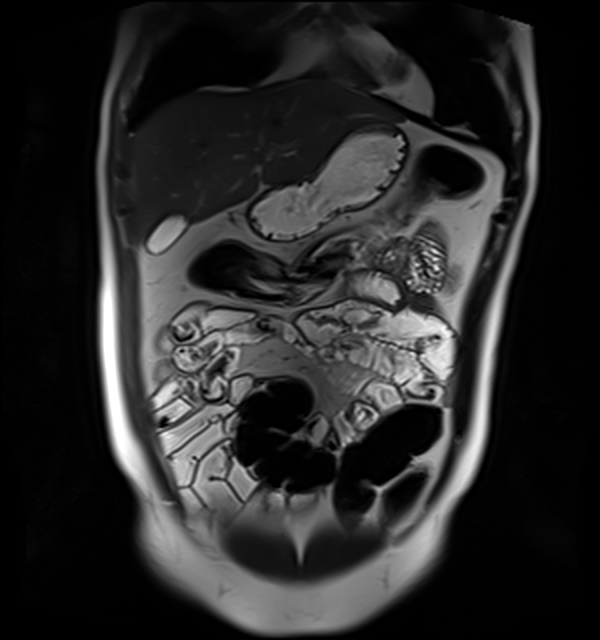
Bowel MRI (enterography), T2-weighted, coronal plane.
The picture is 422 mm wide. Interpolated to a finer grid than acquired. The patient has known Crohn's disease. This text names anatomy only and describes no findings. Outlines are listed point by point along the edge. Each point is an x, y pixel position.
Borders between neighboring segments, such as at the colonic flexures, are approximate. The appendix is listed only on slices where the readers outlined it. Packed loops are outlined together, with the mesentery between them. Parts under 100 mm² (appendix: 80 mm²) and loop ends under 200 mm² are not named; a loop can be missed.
The stomach is seen at outline (382, 124) (393, 124) (405, 132) (409, 153) (397, 179) (377, 201) (359, 211) (340, 213) (315, 233) (295, 241) (266, 241) (248, 227) (244, 210) (256, 196) (268, 188) (309, 178) (348, 132).
The small intestine (jejunum and ileum) occupies outline (428, 222) (435, 226) (435, 233) (447, 252) (447, 265) (455, 276) (455, 291) (439, 298) (439, 313) (457, 334) (455, 371) (439, 402) (441, 407) (433, 403) (404, 403) (392, 407) (361, 433) (346, 439) (334, 461) (329, 449) (316, 447) (311, 441) (296, 436) (306, 427) (306, 418) (319, 416) (320, 412) (324, 416) (333, 416) (340, 408) (345, 408) (354, 399) (354, 388) (372, 374) (345, 361) (322, 363) (313, 355) (300, 353) (279, 337) (244, 345) (239, 371) (253, 374) (253, 381) (235, 402) (237, 433) (229, 440) (229, 451) (241, 467) (260, 482) (281, 486) (294, 494) (307, 494) (323, 488) (321, 499) (303, 515) (266, 511) (261, 493) (231, 515) (209, 509) (188, 511) (178, 497) (170, 468) (160, 451) (150, 407) (150, 394) (166, 376) (176, 371) (170, 363) (170, 352) (162, 347) (162, 336) (172, 316) (190, 302) (207, 302) (210, 306) (253, 308) (260, 314) (279, 314) (289, 318) (294, 312) (313, 306) (316, 302) (312, 300) (320, 292) (327, 290) (325, 293) (330, 298) (339, 298) (342, 274) (358, 267) (354, 260) (362, 248) (381, 248) (398, 236) (411, 238) (422, 224).
The transverse colon lies at outline (430, 144) (453, 146) (477, 160) (485, 174) (479, 191) (459, 203) (418, 211) (407, 227) (392, 229) (386, 225) (383, 239) (377, 245) (364, 245) (345, 271) (325, 291) (316, 293) (311, 301) (301, 305) (272, 305) (214, 293) (188, 279) (190, 264) (222, 240) (239, 240) (258, 252) (267, 252) (284, 262) (291, 262) (338, 226) (363, 224) (370, 220) (385, 222) (388, 204) (398, 188) (410, 179) (422, 148).
The sigmoid colon lies in 2 separate regions: outline (262, 376) (295, 376) (311, 384) (313, 405) (295, 437) (329, 452) (334, 468) (350, 442) (390, 410) (404, 404) (423, 404) (441, 410) (445, 416) (443, 435) (437, 445) (416, 455) (387, 483) (372, 485) (375, 492) (373, 509) (359, 525) (348, 529) (334, 511) (333, 479) (325, 487) (294, 493) (283, 485) (268, 485) (250, 475) (242, 467) (240, 458) (232, 453) (230, 440) (240, 429) (236, 402); outline (418, 464) (427, 466) (429, 481) (417, 505) (401, 521) (389, 525) (384, 523) (380, 519) (380, 496) (384, 488) (397, 482).